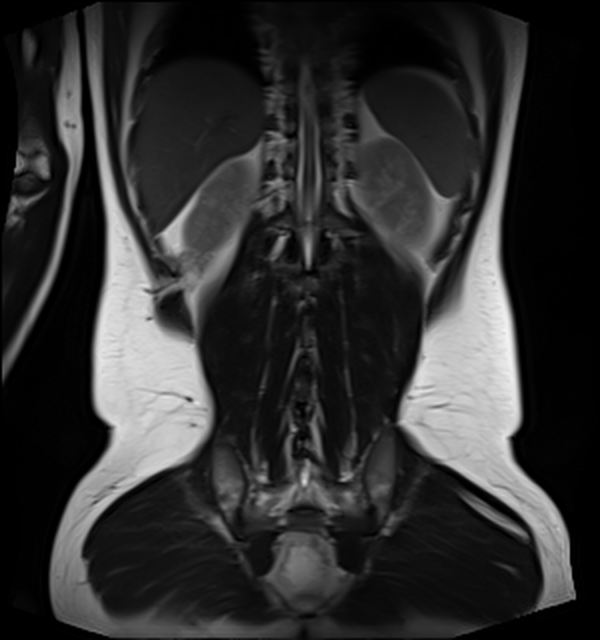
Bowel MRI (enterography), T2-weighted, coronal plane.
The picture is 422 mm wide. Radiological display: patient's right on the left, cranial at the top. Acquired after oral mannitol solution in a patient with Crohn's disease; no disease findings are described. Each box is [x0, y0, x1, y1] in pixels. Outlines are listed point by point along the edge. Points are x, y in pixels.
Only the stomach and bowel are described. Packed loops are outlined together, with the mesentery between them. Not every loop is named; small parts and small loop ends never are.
This slice shows the rectum.
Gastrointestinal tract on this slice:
- Rectum: box [262, 526, 345, 611]